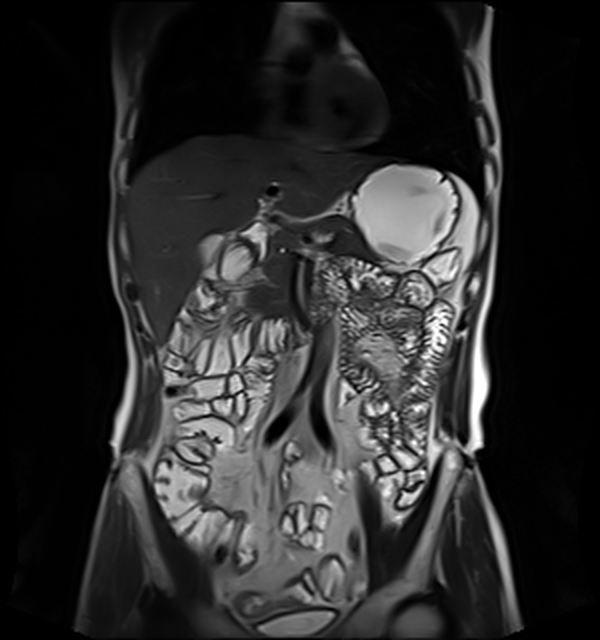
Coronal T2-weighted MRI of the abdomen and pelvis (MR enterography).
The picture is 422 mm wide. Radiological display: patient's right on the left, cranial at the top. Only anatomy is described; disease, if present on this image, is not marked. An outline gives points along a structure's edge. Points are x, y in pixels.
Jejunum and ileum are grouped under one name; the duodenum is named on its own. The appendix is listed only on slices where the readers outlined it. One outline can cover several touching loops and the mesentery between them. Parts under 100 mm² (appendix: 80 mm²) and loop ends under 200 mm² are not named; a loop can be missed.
{"stomach": "outline 236,240 247,240 253,244 259,261 237,283 226,283 218,277 216,271 218,256 228,242; outline 388,162 433,166 447,174 461,194 461,213 453,233 437,253 415,265 394,263 372,251 356,227 348,205 348,198 358,182 376,166", "duodenum": "outline 254,220 261,220 269,230 269,251 265,259 260,259 256,246 240,235; outline 334,256 357,256 365,262 363,277 361,281 356,279 353,282 343,313 338,307 327,320 327,325 312,329 303,343 283,355 262,355 252,345 254,322 270,316 285,316 303,326 306,310 318,291 318,266 322,260", "small intestine (jejunum and ileum)": "outline 248,320 253,322 251,345 262,356 277,360 271,407 253,429 244,431 238,425 235,443 229,449 216,451 209,463 186,459 178,455 174,443 178,441 174,426 180,422 170,417 170,410 190,397 190,388 198,378 221,378 242,365 246,344 234,332 241,330; outline 306,564 311,566 315,586 315,601 311,605 306,603 280,607 253,619 246,619 230,609 238,592 275,592 285,586 290,578 295,578; outline 248,520 251,526 251,545 255,548 257,563 245,575 238,577 232,569 232,556 236,549 234,534 238,531 238,526; outline 288,440 297,442 301,448 301,457 291,466 291,485 284,497 278,483 278,470 282,463 280,452; outline 320,494 329,498 331,515 323,530 325,543 319,551 314,551 300,547 286,537 278,522 290,502 301,500 311,506; outline 366,262 394,272 419,270 433,286 435,295 453,306 449,341 431,394 423,463 410,469 405,474 405,485 387,499 358,471 358,464 372,457 358,441 358,410 364,396 360,393 343,405 338,403 338,358 344,341 340,318 350,301 354,282 361,282 364,277, excluding the area inside outline 380,330 393,342 397,357 401,360 399,375 395,381 380,379 376,368 354,351 356,340 368,332", "cecum": "outline 156,494 199,494 208,504 215,504 231,514 235,520 233,529 223,543 214,541 203,547 184,543 178,539 178,534 164,517 166,514", "ascending colon": "outline 168,416 174,422 179,422 173,426 173,435 177,438 173,442 177,455 196,464 205,462 213,468 209,474 209,489 203,495 164,495 150,487 156,454 164,443 164,424; outline 176,320 183,328 179,353 189,362 197,379 191,384 187,395 166,397 162,387 162,360 170,330", "transverse colon": "outline 202,278 211,280 217,290 213,311 219,316 219,325 215,333 218,336 237,334 245,344 241,365 221,377 198,377 182,355 184,328 176,318; outline 450,246 457,246 461,252 461,267 457,275 453,271 436,269 428,271 426,277 418,269 424,260", "descending colon": "outline 422,464 425,468 425,477 406,483 406,474; outline 436,270 453,272 455,276 455,289 449,297 444,297 428,281 428,272", "sigmoid colon": "outline 326,554 337,554 345,564 349,586 347,601 330,603 322,599 317,591 314,593 316,586 312,568; outline 424,478 417,499 400,517 394,509 398,492 406,484"}